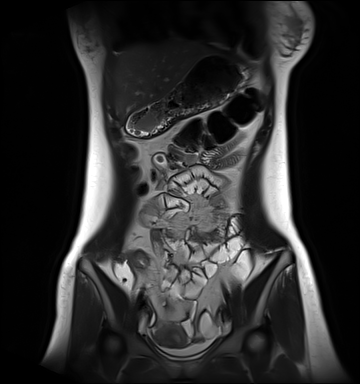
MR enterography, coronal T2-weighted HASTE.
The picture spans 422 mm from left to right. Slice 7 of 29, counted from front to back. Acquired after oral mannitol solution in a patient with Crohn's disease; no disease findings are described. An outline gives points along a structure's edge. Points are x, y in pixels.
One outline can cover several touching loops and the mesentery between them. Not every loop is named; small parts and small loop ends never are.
Seen on this image: the stomach on both sides of the midline, the jejunum/ileum on both sides of the midline, the cecum on the patient's right, the transverse colon on both sides of the midline and the sigmoid colon.
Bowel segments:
- Stomach: outline 214,54 241,59 251,64 254,67 254,71 247,85 222,104 181,119 155,137 138,139 126,134 123,125 127,116 133,110 166,96 198,61
- Jejunum/ileum: outline 136,249 143,250 149,256 150,261 147,267 141,270 136,270 135,273 128,259 122,254; outline 238,133 242,134 242,139 224,155 225,157 234,153 238,154 237,162 232,166 218,169 216,172 229,180 229,183 220,190 220,195 227,205 222,211 228,215 239,213 243,216 243,231 246,237 246,244 233,259 218,266 217,271 208,280 197,298 196,315 199,314 196,320 196,329 208,339 190,339 187,338 186,331 182,329 180,321 186,316 191,302 187,299 179,299 168,291 161,291 162,252 160,249 157,252 154,250 150,239 150,229 144,227 140,223 139,212 150,199 166,190 162,187 163,184 171,176 197,163 198,156 202,151 212,149 216,146 223,146, not counting the area inside outline 193,194 201,196 212,207 211,213 216,223 214,228 209,231 199,231 197,226 192,224 184,231 183,237 178,238 173,235 167,227 157,226 162,219 169,220 178,212 188,212 191,203 184,197 and outline 177,251 182,252 189,265 178,265 173,261 173,252; outline 147,299 151,302 157,315 156,323 158,326 154,330 152,335 146,324 147,316 144,312
- Cecum: outline 120,255 123,255 127,259 129,265 135,274 135,281 131,287 126,286 118,280 112,271 111,262
- Transverse colon: outline 126,143 136,147 138,154 135,159 132,160 128,158 123,148; outline 143,181 148,184 149,189 145,195 139,195 136,191 136,187; outline 247,87 256,88 263,100 262,109 249,124 239,127 237,132 223,143 209,149 201,147 198,150 196,160 191,164 174,170 173,173 158,183 151,181 150,171 153,167 151,157 153,154 156,152 166,153 168,145 172,142 172,138 188,121 199,117 205,122 207,116 211,112 220,110 236,94
- Sigmoid colon: outline 205,308 217,323 216,332 208,338 205,337 197,329 197,320 200,313; outline 244,248 251,248 253,250 255,257 254,268 248,278 243,282 233,278 230,281 231,290 228,291 222,279 227,273 228,268 234,261 237,254